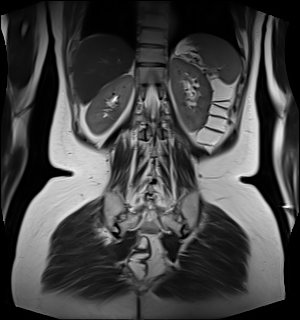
Magnetic resonance enterography at 3 T, coronal T2 HASTE.
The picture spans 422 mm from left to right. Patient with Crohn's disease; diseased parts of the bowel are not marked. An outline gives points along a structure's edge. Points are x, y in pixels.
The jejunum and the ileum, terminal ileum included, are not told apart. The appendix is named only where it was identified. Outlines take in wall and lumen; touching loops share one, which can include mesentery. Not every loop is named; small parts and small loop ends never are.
The stomach is seen at outline 185,38 190,38 199,46 200,57 194,62 186,61 174,53 176,45.
The descending colon lies at outline 213,78 218,78 226,84 234,84 235,94 229,109 228,124 225,132 215,145 205,147 197,143 196,133 204,125 207,118 208,108 212,97 211,80.
The rectum lies at outline 142,236 147,237 149,240 151,255 146,260 147,274 143,279 136,279 127,266 127,260 135,250 134,248.